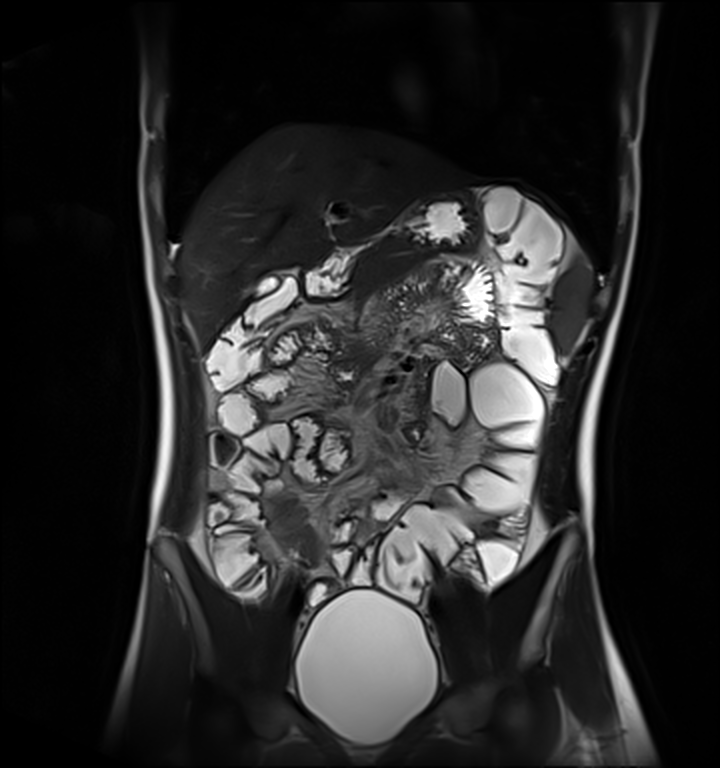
MR enterography, coronal T2-weighted HASTE.
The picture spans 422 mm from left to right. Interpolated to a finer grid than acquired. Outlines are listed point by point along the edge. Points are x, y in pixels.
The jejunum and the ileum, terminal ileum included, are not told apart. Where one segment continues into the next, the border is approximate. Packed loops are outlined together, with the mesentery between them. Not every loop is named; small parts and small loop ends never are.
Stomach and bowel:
- Stomach: outline (350, 244) (363, 244) (365, 249) (355, 262) (347, 291) (337, 301) (306, 301) (300, 295) (298, 272) (319, 262) (334, 246); outline (466, 192) (479, 202) (483, 222) (483, 241) (477, 253) (456, 255) (422, 249) (402, 233) (400, 220) (422, 200)
- Small intestine (jejunum and ileum): outline (446, 258) (479, 260) (491, 268) (495, 280) (497, 353) (464, 379) (430, 343) (434, 328) (450, 309) (445, 295) (430, 295) (415, 311) (397, 318) (389, 351) (349, 389) (334, 383) (311, 357) (300, 357) (291, 370) (293, 385) (287, 397) (265, 413) (270, 420) (289, 420) (300, 412) (313, 412) (330, 426) (347, 428) (351, 434) (351, 463) (319, 489) (306, 489) (287, 467) (283, 470) (285, 495) (295, 496) (311, 518) (309, 529) (317, 536) (317, 561) (311, 567) (294, 563) (272, 547) (269, 533) (262, 533) (259, 545) (263, 555) (277, 564) (277, 579) (265, 601) (257, 605) (236, 601) (212, 571) (210, 548) (216, 536) (232, 530) (253, 530) (254, 524) (247, 519) (230, 521) (232, 508) (222, 495) (226, 470) (240, 457) (242, 442) (216, 425) (214, 406) (218, 394) (255, 376) (264, 367) (266, 342) (290, 324) (327, 314) (352, 336) (371, 340) (380, 329) (382, 292) (419, 272) (426, 262); outline (388, 484) (417, 484) (419, 489) (399, 517) (383, 528) (385, 531) (375, 544) (373, 585) (342, 587) (325, 603) (308, 607) (306, 588) (310, 580) (334, 575) (326, 559) (332, 524) (354, 508) (363, 514) (366, 502); outline (426, 360) (433, 364) (433, 385) (429, 392) (431, 425) (425, 430) (419, 445) (410, 445) (402, 435) (402, 426) (420, 419) (420, 406) (412, 395) (412, 382); outline (504, 518) (529, 518) (525, 543) (517, 542) (519, 557) (513, 569) (493, 585) (476, 583) (463, 573) (450, 573) (462, 544) (481, 542) (486, 532) (498, 531)
- Cecum: outline (216, 500) (225, 500) (229, 504) (230, 522) (247, 520) (253, 524) (253, 529) (232, 529) (216, 535) (209, 548) (210, 561) (204, 543) (204, 510)
- Ascending colon: outline (210, 430) (221, 430) (239, 440) (241, 451) (221, 472) (221, 499) (206, 505) (204, 440); outline (286, 274) (297, 278) (299, 299) (295, 307) (269, 333) (246, 325) (238, 314) (246, 304) (252, 303) (250, 300) (275, 290)
- Transverse colon: outline (236, 316) (250, 328) (259, 328) (264, 334) (271, 332) (263, 340) (263, 367) (237, 387) (216, 393) (204, 373) (204, 356) (216, 336); outline (496, 184) (509, 184) (525, 196) (521, 213) (507, 229) (484, 231) (480, 198)
- Descending colon: outline (528, 196) (541, 200) (565, 230) (563, 259) (543, 296) (545, 325) (559, 362) (555, 387) (546, 387) (535, 375) (526, 373) (526, 368) (513, 357) (500, 351) (498, 260) (486, 245) (486, 232) (511, 228)
- Sigmoid colon: outline (442, 358) (463, 376) (466, 400) (470, 376) (480, 366) (494, 360) (521, 366) (545, 404) (543, 459) (535, 499) (525, 510) (526, 514) (533, 510) (531, 515) (504, 515) (499, 523) (485, 528) (489, 531) (481, 541) (462, 543) (449, 573) (438, 571) (421, 605) (412, 607) (374, 585) (376, 544) (410, 504) (431, 504) (432, 494) (440, 486) (453, 484) (468, 464) (479, 462) (482, 444) (488, 437) (488, 432) (476, 423) (469, 399) (467, 417) (457, 429) (450, 431) (436, 417) (430, 401) (436, 367) (432, 360)